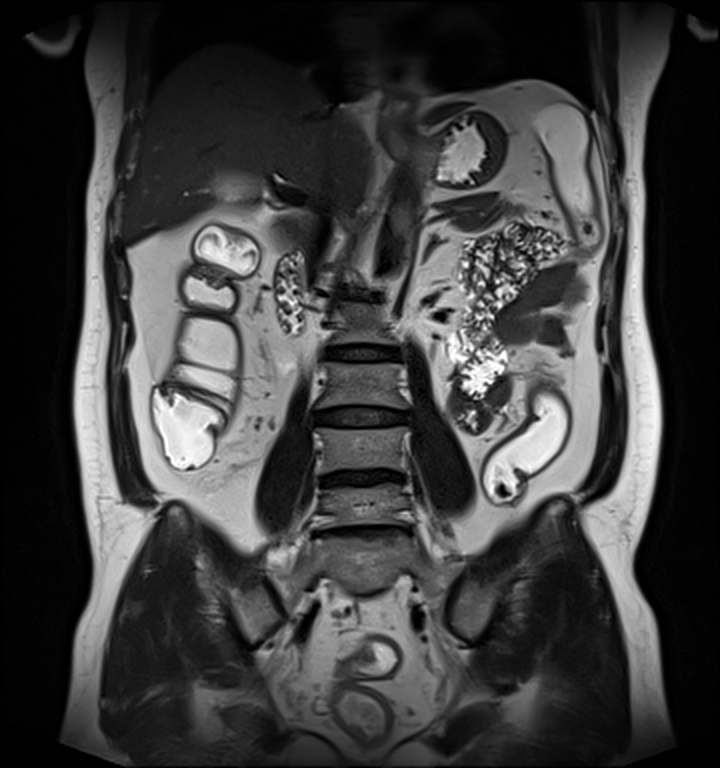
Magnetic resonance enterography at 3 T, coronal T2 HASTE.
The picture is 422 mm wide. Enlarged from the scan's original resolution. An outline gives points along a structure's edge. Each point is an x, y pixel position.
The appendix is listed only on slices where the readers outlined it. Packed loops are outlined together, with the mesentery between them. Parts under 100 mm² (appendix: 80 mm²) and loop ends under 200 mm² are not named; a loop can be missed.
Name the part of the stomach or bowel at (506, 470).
Descending colon.
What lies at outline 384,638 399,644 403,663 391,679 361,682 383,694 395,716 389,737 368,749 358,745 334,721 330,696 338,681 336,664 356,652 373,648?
Rectum.
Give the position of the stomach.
Outline 466,110 483,110 497,120 507,136 507,155 497,175 483,187 440,189 430,177 436,157 434,134.
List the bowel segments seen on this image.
The slice passes through the stomach to the left of the midline, the duodenum to the right of the midline, the small bowel to the left of the midline, the ascending colon to the right of the midline, the descending colon to the left of the midline, the sigmoid colon and the rectum.